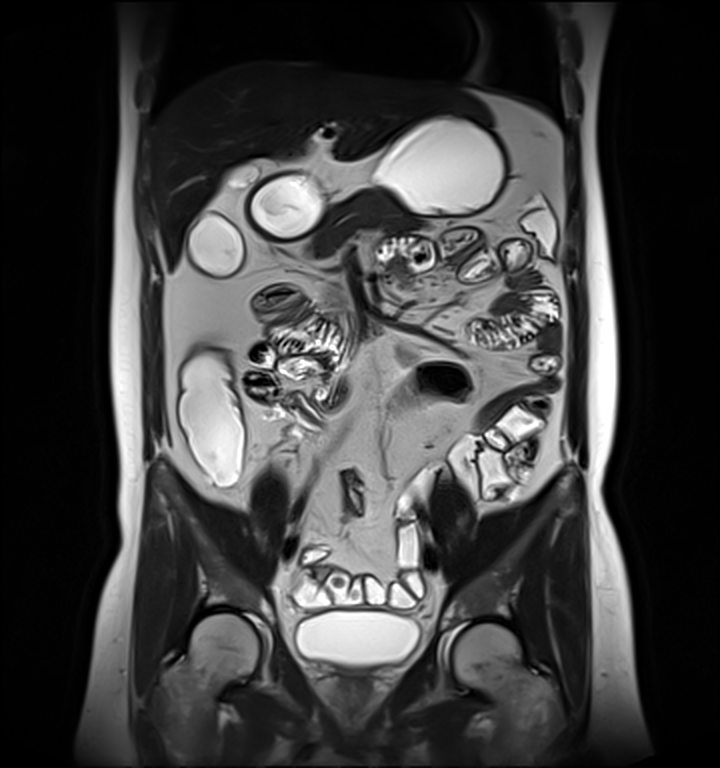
Bowel MRI (enterography), T2-weighted, coronal plane.
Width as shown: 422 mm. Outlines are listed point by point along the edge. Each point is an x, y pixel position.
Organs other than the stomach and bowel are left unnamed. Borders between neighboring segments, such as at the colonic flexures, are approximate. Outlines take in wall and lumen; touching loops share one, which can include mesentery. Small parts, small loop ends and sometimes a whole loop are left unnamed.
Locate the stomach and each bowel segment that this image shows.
Seen on this image: the stomach on both sides of the midline, the duodenum, the small intestine (jejunum and ileum) on both sides of the midline, the cecum to the right of the midline, the ascending colon to the right of the midline, the transverse colon to the right of the midline, the descending colon to the left of the midline and the sigmoid colon.
The stomach appears in 2 parts: outline 282,170 301,170 313,176 327,194 323,221 313,233 295,243 262,239 244,215 244,200 250,188; outline 442,112 491,126 509,154 511,177 503,193 491,207 471,217 416,215 387,191 370,183 376,158 396,134.
The duodenum occupies outline 388,234 411,234 407,256 411,295 407,301 401,302 395,319 383,328 379,339 368,337 354,341 341,321 328,321 326,314 349,314 352,310 371,314 384,303 380,299 380,284 384,276 393,278 394,270 386,269 376,261 374,246.
The small intestine (jejunum and ileum) appears in 2 parts: outline 274,282 299,286 328,322 343,324 351,344 349,361 339,372 345,394 341,405 323,416 317,431 310,431 301,439 288,437 284,431 288,420 272,419 268,408 248,399 240,387 240,378 248,367 246,350 262,335 248,302 256,290, excluding the area inside outline 284,380 309,382 309,389 284,389; outline 450,226 477,226 490,246 506,238 527,240 533,246 537,269 559,296 561,385 551,394 551,413 537,436 539,449 533,467 513,497 501,501 478,499 451,475 437,480 427,501 417,510 419,571 425,580 425,595 413,609 348,607 306,611 290,599 290,592 300,579 300,552 312,544 325,544 331,550 325,560 328,564 341,566 352,574 369,572 382,582 391,582 398,575 396,520 392,512 410,478 422,466 443,460 458,438 475,432 476,414 488,400 540,377 528,369 528,358 536,351 533,343 504,351 476,345 470,339 468,322 489,318 490,304 506,291 501,275 481,283 462,283 456,277 456,268 445,261 423,273 414,273 408,267 412,234 437,238.
The cecum is seen at outline 202,454 243,456 245,471 241,479 227,489 212,487 206,479 206,472 196,465.
Ascending colon: outline 202,340 233,352 235,389 243,404 247,428 245,451 242,449 241,453 202,453 194,457 186,449 186,438 176,419 176,372 188,348.
Transverse colon: outline 208,210 217,210 233,220 245,238 245,263 239,273 227,279 202,275 186,257 188,230.
Descending colon: outline 534,192 543,192 557,214 557,253 561,256 557,263 542,261 538,257 536,242 522,233 518,223 518,218 524,213 522,204.
Sigmoid colon, 2 separate parts: outline 344,468 357,468 365,482 365,513 361,517 348,517 344,511 338,479; outline 434,360 459,364 473,380 473,395 465,403 436,399 417,409 388,411 390,392 420,364.